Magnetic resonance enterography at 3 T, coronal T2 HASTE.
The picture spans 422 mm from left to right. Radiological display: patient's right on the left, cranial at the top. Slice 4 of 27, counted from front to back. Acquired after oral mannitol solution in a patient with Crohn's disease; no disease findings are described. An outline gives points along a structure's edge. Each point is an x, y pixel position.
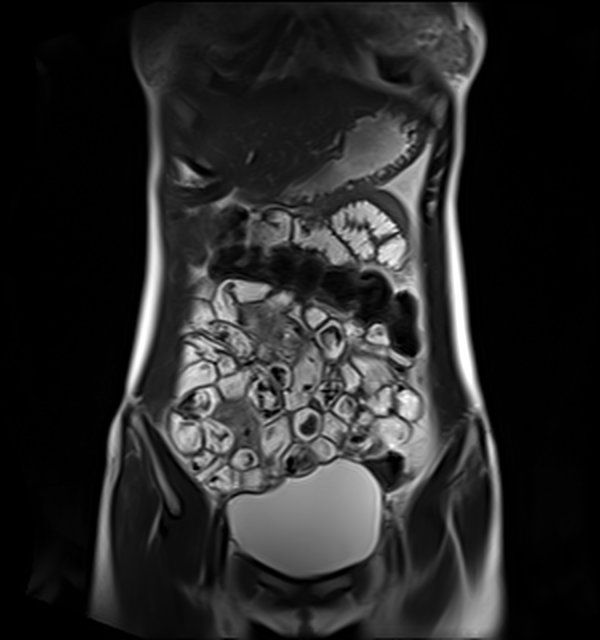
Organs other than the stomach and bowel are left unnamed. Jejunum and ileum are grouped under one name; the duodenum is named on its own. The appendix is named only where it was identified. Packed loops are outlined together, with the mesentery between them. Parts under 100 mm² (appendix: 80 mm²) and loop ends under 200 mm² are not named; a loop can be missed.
Seen on this image: the stomach, the small intestine (jejunum and ileum) on both sides of the midline, the ascending colon on the patient's right, the transverse colon on both sides of the midline and the sigmoid colon on the patient's left.
Bowel segments:
- Stomach: outline (380, 106) (407, 106) (427, 116) (427, 141) (413, 163) (381, 185) (328, 197) (317, 205) (286, 207) (272, 201) (282, 184) (311, 172) (338, 149) (344, 130) (356, 116)
- Small intestine (jejunum and ileum): outline (224, 278) (259, 280) (278, 288) (303, 292) (323, 302) (323, 307) (340, 320) (355, 318) (362, 324) (383, 322) (389, 347) (401, 352) (404, 358) (415, 360) (407, 372) (407, 383) (421, 396) (423, 407) (421, 415) (409, 424) (409, 439) (395, 447) (384, 447) (369, 457) (340, 453) (325, 463) (318, 463) (305, 475) (286, 475) (261, 489) (240, 487) (229, 493) (206, 491) (196, 481) (190, 460) (172, 445) (166, 418) (180, 401) (178, 378) (184, 369) (182, 336) (190, 325) (194, 298) (200, 286) (213, 288), not counting the area inside outline (250, 304) (269, 306) (289, 322) (279, 334) (277, 351) (258, 341) (244, 327) (244, 306) and outline (228, 400) (245, 400) (249, 404) (251, 417) (257, 422) (257, 435) (261, 444) (259, 453) (247, 445) (240, 445) (234, 432) (216, 417) (220, 406); outline (362, 192) (391, 192) (405, 206) (409, 249) (407, 261) (399, 271) (375, 261) (344, 267) (332, 263) (325, 251) (294, 245) (287, 239) (264, 243) (258, 237) (258, 226) (268, 210) (279, 208) (302, 218) (321, 218) (328, 213) (326, 206) (330, 202)
- Ascending colon: outline (206, 204) (213, 204) (217, 208) (217, 217) (213, 226) (213, 239) (205, 246) (205, 261) (196, 265) (188, 253) (188, 228) (192, 225) (192, 218)
- Transverse colon: outline (232, 204) (247, 210) (244, 246) (250, 242) (263, 242) (265, 248) (272, 242) (289, 242) (298, 248) (311, 248) (325, 252) (332, 264) (344, 268) (377, 268) (389, 278) (394, 292) (407, 290) (415, 294) (419, 300) (417, 357) (404, 355) (388, 343) (383, 319) (362, 323) (353, 311) (340, 313) (303, 291) (259, 279) (226, 275) (219, 283) (214, 283) (208, 277) (208, 266) (216, 253) (212, 249) (214, 230) (220, 212)
- Sigmoid colon: outline (386, 448) (395, 448) (405, 456) (402, 474) (413, 474) (405, 485) (400, 483) (393, 491) (384, 491) (372, 472) (360, 463) (362, 458) (381, 458) (380, 452)